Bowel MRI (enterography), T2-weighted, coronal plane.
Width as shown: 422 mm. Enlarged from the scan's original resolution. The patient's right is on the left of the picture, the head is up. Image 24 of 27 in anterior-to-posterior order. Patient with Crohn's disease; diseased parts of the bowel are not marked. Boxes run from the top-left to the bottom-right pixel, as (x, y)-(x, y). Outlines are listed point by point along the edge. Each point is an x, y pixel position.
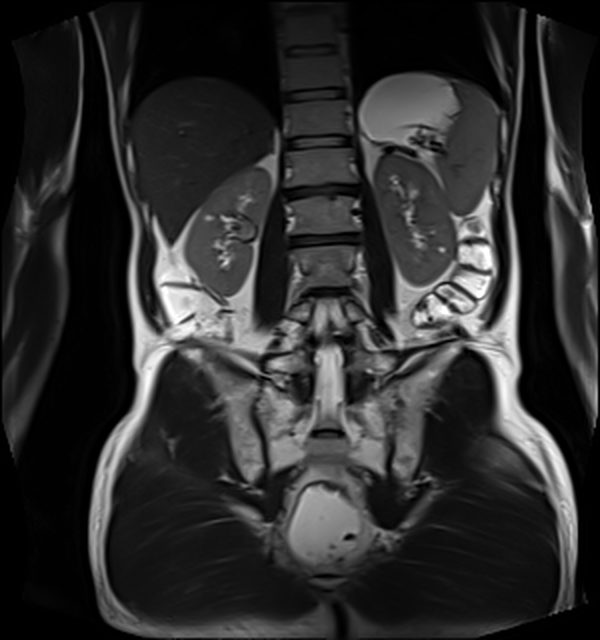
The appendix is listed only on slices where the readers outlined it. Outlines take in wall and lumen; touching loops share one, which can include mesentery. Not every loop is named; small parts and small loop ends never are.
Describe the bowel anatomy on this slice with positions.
The stomach occupies box (356, 70)-(463, 147).
The cecum occupies outline (220, 310) (229, 310) (235, 316) (235, 337) (229, 343) (190, 343) (187, 339) (181, 343) (170, 343) (164, 337) (164, 330) (178, 320) (215, 316).
The ascending colon lies at outline (182, 266) (189, 270) (191, 279) (209, 292) (220, 306) (225, 306) (225, 309) (211, 315) (178, 319) (168, 325) (158, 297) (158, 284) (168, 270) (179, 270).
Descending colon: outline (472, 214) (481, 218) (493, 246) (495, 267) (491, 287) (471, 315) (448, 323) (431, 337) (418, 337) (410, 323) (410, 310) (422, 294) (445, 280) (454, 269) (456, 226) (460, 218).
Rectum: box (284, 480)-(365, 567).